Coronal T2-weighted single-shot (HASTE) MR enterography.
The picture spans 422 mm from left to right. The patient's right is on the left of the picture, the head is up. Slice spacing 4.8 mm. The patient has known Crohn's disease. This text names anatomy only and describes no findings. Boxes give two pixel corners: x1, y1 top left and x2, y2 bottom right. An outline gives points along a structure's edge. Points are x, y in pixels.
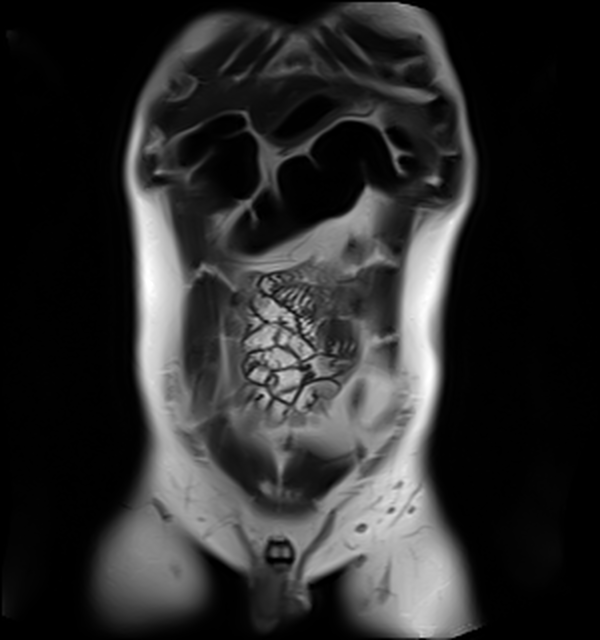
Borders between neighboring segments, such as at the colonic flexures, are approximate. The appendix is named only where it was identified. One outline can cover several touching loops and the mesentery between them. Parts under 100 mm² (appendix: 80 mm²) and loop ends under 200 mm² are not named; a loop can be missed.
{"stomach": "outline 326,86 355,86 369,92 375,98 375,111 371,115 338,119 289,153 276,149 266,137 268,130 304,94", "small intestine": "box x1=232 y1=258 x2=357 y2=427", "ascending colon": "outline 224,114 243,116 247,127 210,149 195,167 174,169 168,161 166,148 190,128 211,122", "transverse colon": "outline 246,128 261,144 261,181 257,189 235,207 212,213 196,201 192,172 224,140; outline 338,122 367,122 382,132 388,124 405,126 411,134 415,151 410,153 396,147 388,137 387,151 391,154 391,163 400,176 407,174 398,163 398,158 405,154 423,169 415,175 408,173 411,183 405,187 387,193 370,187 353,213 320,221 303,237 282,243 263,255 242,257 228,249 224,234 258,192 272,183 280,158 305,148 318,134", "sigmoid colon": "box x1=316 y1=320 x2=353 y2=339"}